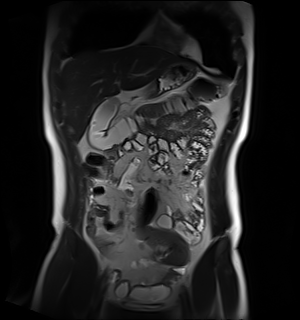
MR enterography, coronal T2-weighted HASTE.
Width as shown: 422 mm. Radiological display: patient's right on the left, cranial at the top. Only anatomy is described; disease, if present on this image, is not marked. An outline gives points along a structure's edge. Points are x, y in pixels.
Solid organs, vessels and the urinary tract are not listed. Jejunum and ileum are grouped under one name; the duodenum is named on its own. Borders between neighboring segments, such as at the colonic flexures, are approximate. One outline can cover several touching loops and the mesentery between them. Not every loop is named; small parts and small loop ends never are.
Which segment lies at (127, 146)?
Jejunum/ileum.
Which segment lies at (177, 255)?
Sigmoid colon.
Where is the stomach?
Outline 184,59 191,59 197,64 196,73 192,78 181,86 164,92 158,96 150,98 145,94 144,90 169,65.
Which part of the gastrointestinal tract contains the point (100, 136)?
Transverse colon.
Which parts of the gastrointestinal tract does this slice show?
The slice passes through the stomach, the jejunum/ileum on both sides, the transverse colon on both sides and the sigmoid colon.